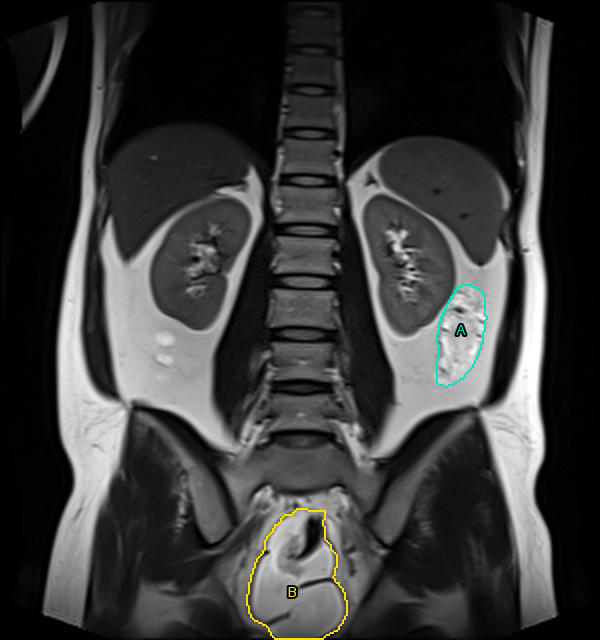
Bowel MRI (enterography), T2-weighted, coronal plane, with regions outlined and lettered.
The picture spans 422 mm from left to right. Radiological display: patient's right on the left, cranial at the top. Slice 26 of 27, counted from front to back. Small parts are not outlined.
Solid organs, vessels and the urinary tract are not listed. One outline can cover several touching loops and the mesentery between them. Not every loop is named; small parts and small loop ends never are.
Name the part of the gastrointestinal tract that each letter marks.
A: descending colon
B: rectum